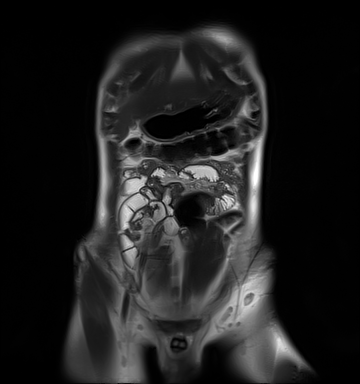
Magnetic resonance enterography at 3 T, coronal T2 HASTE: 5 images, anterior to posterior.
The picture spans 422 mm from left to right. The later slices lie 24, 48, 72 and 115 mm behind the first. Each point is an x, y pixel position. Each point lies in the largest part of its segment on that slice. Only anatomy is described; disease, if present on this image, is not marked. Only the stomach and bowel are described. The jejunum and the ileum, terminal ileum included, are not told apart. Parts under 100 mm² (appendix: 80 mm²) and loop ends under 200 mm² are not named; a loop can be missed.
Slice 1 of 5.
Stomach (221, 107), small intestine (127, 213), transverse colon (216, 142), sigmoid colon (187, 212).
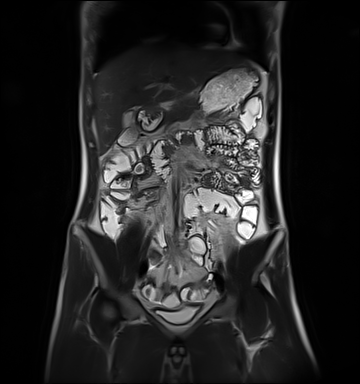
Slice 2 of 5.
Stomach (223, 93), small intestine (250, 194), cecum (110, 222), ascending colon (119, 191), transverse colon (118, 163), descending colon (249, 216), sigmoid colon (205, 200).
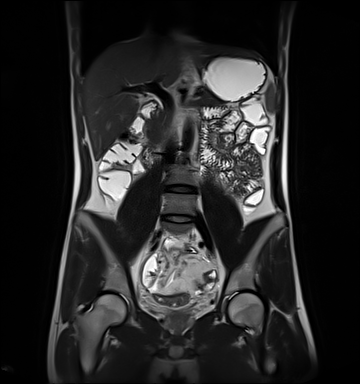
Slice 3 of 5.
Stomach (232, 79), duodenum (149, 155), small intestine (206, 113), ascending colon (114, 177), transverse colon (247, 107), descending colon (259, 136), sigmoid colon (170, 243).
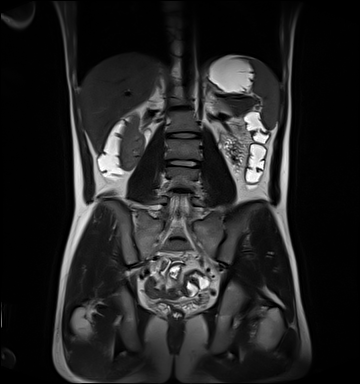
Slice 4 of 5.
Stomach (232, 74), small intestine (189, 286), ascending colon (108, 163), descending colon (257, 152), sigmoid colon (175, 261), rectum (176, 314).
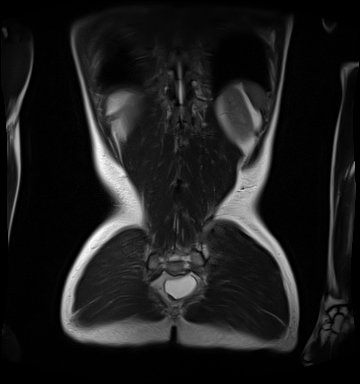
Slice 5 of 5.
Rectum (178, 288).
In order along the tract: stomach (slices 1, 2, 3 and 4); duodenum (slice 3); small intestine (slices 1, 2, 3 and 4); cecum (slice 2); ascending colon (slices 2, 3 and 4); transverse colon (slices 1, 2 and 3); descending colon (slices 2, 3 and 4); sigmoid colon (slices 1, 2, 3 and 4); rectum (slices 4 and 5).